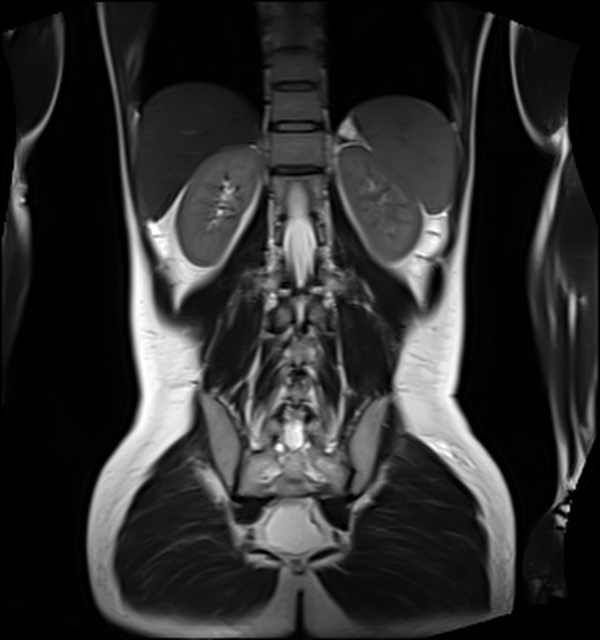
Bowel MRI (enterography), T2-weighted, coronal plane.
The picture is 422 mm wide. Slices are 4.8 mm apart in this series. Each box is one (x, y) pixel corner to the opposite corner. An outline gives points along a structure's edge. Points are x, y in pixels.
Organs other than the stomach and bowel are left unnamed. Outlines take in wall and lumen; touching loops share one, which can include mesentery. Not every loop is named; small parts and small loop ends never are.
This slice shows the ascending colon on the patient's right, the descending colon on the patient's left and the rectum.
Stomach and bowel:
- Ascending colon: outline 164,218 171,232 171,253 174,256 183,256 195,268 195,277 191,281 178,279 174,260 166,259 154,241 152,232 156,224
- Descending colon: outline 430,220 441,220 441,243 429,267 419,277 414,277 408,269 408,262
- Rectum: box (262, 498) to (325, 555)